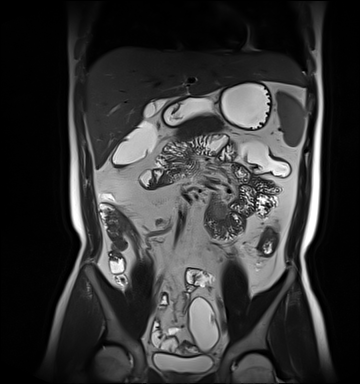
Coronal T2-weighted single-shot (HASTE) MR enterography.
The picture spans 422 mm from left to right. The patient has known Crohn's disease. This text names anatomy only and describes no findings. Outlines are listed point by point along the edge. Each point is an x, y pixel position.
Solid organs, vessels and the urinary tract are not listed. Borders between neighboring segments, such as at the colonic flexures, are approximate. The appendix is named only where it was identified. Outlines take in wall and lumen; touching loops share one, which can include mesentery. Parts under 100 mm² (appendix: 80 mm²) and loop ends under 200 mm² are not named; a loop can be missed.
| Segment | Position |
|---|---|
| stomach | outline 244,81 261,82 270,91 272,100 270,115 266,124 260,129 244,130 233,126 224,119 217,108 211,114 196,116 176,127 168,127 161,119 164,107 180,96 201,95 215,102 224,88 |
| small intestine (jejunum and ileum) | outline 100,192 112,193 114,195 114,203 134,225 140,236 142,246 144,247 146,244 149,246 147,252 145,252 141,258 134,250 130,240 124,237 127,241 127,247 121,253 126,262 124,273 128,281 124,288 116,282 114,275 109,269 108,253 113,243 100,225 101,221 97,214 96,196; outline 222,133 227,134 235,143 237,162 248,168 251,174 261,173 261,177 272,180 282,188 277,195 277,204 270,209 265,217 261,217 256,213 251,214 246,218 244,231 237,239 232,243 224,244 218,243 208,234 203,224 203,215 213,195 216,195 225,204 228,204 238,196 239,183 233,175 231,165 228,162 217,162 202,156 197,156 199,167 191,176 182,177 171,184 151,190 143,188 138,182 138,177 143,171 155,166 155,158 168,141 186,141 199,135; outline 157,219 161,219 167,223 169,228 161,234 148,238 149,233 161,228 155,223; outline 155,318 159,319 160,326 164,331 169,327 174,326 180,328 180,330 176,334 178,340 180,342 184,340 188,341 197,349 197,352 186,355 176,354 163,351 153,346 149,340 149,336 152,322; outline 162,292 166,292 168,295 168,304 164,310 160,310 157,307; outline 187,267 201,269 212,274 215,278 210,285 198,287 187,298 184,294 184,272 |
| ascending colon | outline 123,140 129,140 139,145 146,152 146,155 140,162 133,163 127,167 115,167 109,160 109,156 114,149 115,144 |
| transverse colon | outline 143,122 149,122 157,127 157,141 153,149 147,153 134,141 129,139 121,140; outline 252,140 259,140 268,147 269,158 263,172 250,172 250,168 256,168 257,166 245,162 245,159 242,157 243,152 240,146 243,143 |
| descending colon | outline 275,219 279,220 279,243 269,257 260,256 257,252 257,242 260,238 262,231 266,227 271,226; outline 269,149 274,156 284,159 290,165 290,173 286,177 277,177 270,172 264,172 270,158 |
| sigmoid colon | outline 197,296 205,298 210,303 219,328 219,339 214,347 208,351 198,350 187,327 188,305 |